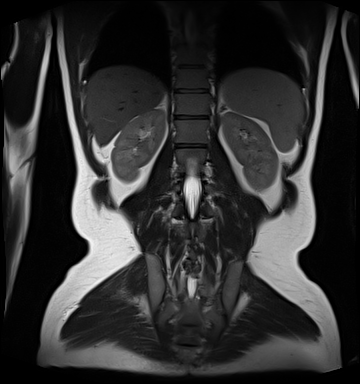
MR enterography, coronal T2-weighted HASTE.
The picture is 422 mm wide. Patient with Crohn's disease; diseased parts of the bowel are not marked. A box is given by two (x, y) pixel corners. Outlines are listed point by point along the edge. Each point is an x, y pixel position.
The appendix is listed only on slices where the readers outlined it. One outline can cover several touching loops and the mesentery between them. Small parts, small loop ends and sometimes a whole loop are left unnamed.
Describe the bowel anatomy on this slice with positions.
No stomach, small bowel, colon or rectum is identified on this slice.